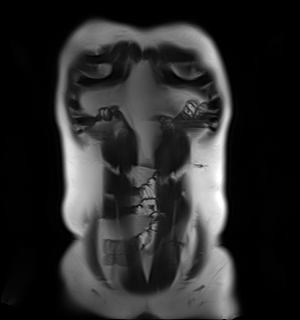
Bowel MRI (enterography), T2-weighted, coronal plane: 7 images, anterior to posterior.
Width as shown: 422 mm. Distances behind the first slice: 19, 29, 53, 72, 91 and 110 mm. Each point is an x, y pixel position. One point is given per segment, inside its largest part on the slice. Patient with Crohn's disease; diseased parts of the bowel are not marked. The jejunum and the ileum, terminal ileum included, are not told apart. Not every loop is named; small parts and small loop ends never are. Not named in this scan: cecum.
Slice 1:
Small intestine (143, 237).
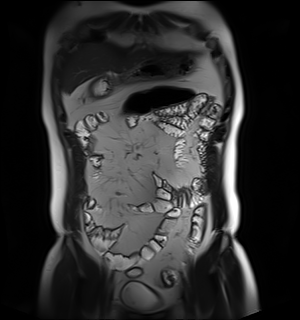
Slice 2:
Stomach (172, 65), small intestine (194, 201), transverse colon (142, 102), descending colon (199, 217), sigmoid colon (197, 233).
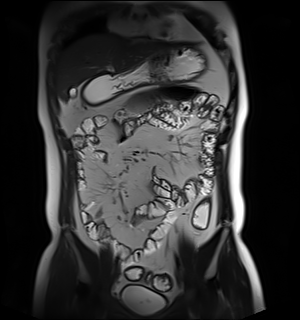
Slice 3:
Stomach (186, 63), small intestine (203, 191), ascending colon (121, 137), transverse colon (139, 103), descending colon (204, 206), sigmoid colon (163, 282).
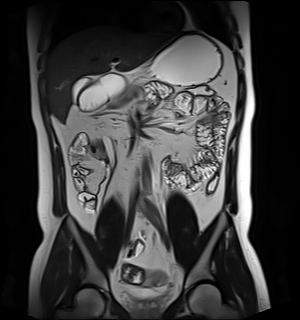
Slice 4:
Stomach (193, 59), duodenum (154, 100), small intestine (182, 180), ascending colon (104, 149), transverse colon (204, 90), descending colon (212, 184), sigmoid colon (133, 275).
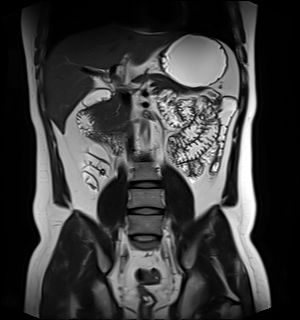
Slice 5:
Stomach (193, 60), duodenum (85, 120), small intestine (193, 128), ascending colon (97, 150), transverse colon (214, 96), descending colon (229, 104), sigmoid colon (152, 277), rectum (148, 301).
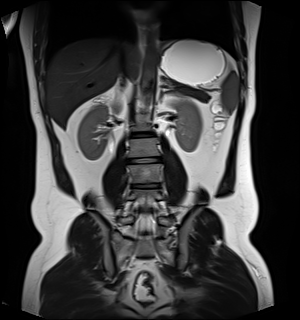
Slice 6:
Stomach (196, 63), duodenum (100, 99), descending colon (220, 115), rectum (143, 292).
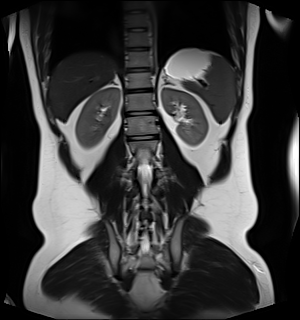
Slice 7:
Stomach (188, 63).
Summary: stomach on slices 2, 3, 4, 5, 6 and 7; duodenum on slices 4, 5 and 6; small intestine on slices 1, 2, 3, 4 and 5; ascending colon on slices 3, 4 and 5; transverse colon on slices 2, 3, 4 and 5; descending colon on slices 2, 3, 4, 5 and 6; sigmoid colon on slices 2, 3, 4 and 5; rectum on slices 5 and 6.